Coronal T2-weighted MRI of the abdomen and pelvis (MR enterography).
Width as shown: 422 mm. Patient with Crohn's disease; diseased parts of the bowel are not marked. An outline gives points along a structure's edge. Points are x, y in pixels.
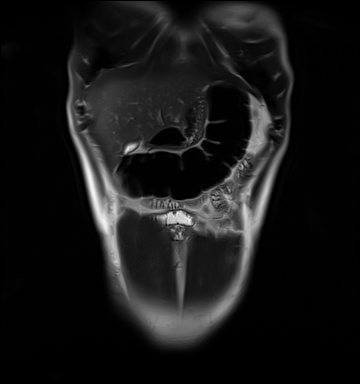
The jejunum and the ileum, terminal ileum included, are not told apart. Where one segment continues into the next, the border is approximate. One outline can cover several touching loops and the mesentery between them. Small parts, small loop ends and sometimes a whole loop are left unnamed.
The stomach occupies outline 202,93 206,94 207,108 202,127 202,135 197,142 179,150 149,148 145,145 146,138 164,125 178,124 184,126 185,111 193,99.
The small intestine appears in 2 parts: outline 165,199 177,201 185,210 194,214 195,221 192,226 194,233 190,237 182,241 174,240 169,229 155,219 155,214 164,210 155,207 155,203 157,200; outline 226,184 230,187 230,192 224,195 226,207 223,209 217,209 211,203 211,192.
The transverse colon lies at outline 218,83 233,84 245,91 249,97 251,135 245,153 231,169 230,174 222,182 203,191 193,198 175,199 169,196 133,198 128,196 122,185 122,178 117,171 122,158 135,153 151,153 156,151 180,154 189,148 199,147 205,138 206,126 209,122 207,90 210,86.